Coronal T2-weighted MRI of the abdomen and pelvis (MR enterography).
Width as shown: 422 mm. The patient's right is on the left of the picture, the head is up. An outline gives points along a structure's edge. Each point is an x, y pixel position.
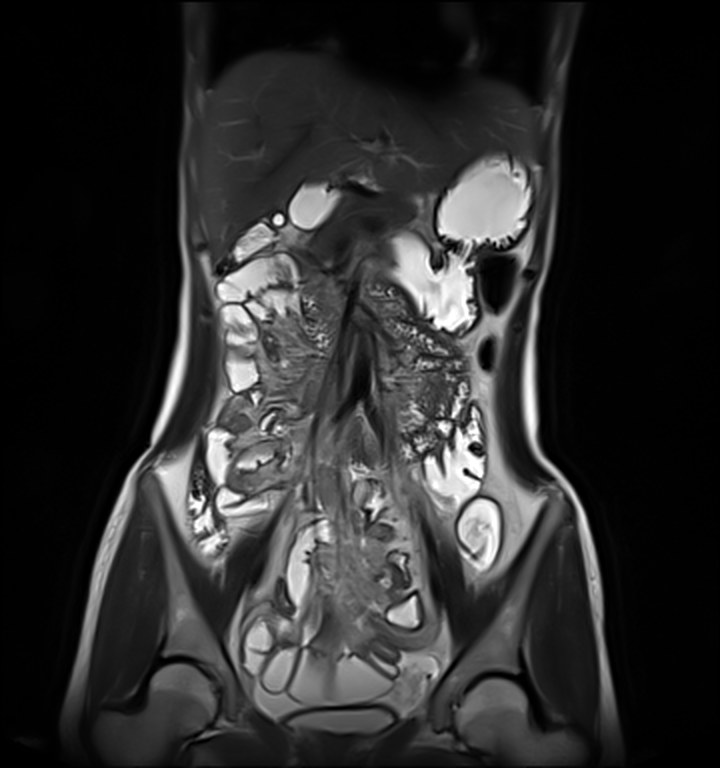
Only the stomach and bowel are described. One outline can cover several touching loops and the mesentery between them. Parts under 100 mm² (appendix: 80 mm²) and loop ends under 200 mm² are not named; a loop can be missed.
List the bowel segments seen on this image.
The slice passes through the stomach on the patient's left, the duodenum, the small intestine (jejunum and ileum) on both sides of the midline, the cecum on the patient's right, the ascending colon on the patient's right, the transverse colon on the patient's left, the descending colon on the patient's left and the sigmoid colon.
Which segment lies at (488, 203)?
Stomach.
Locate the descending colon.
Outline 476,492 493,494 493,497 499,504 497,515 490,517 479,511 474,513 468,509 466,502; outline 486,254 513,254 519,260 511,297 501,313 492,313 486,307 476,275 476,264.
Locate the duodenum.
Outline 306,180 327,180 339,192 327,217 311,229 290,223 286,209 290,194.
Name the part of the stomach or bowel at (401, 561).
Sigmoid colon.
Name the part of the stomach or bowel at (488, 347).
Transverse colon.